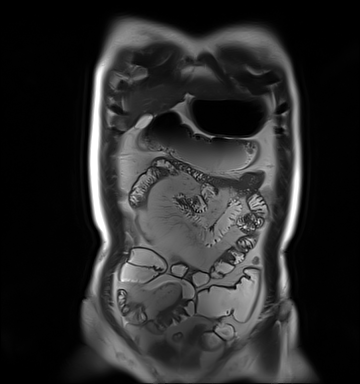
Coronal T2-weighted single-shot (HASTE) MR enterography.
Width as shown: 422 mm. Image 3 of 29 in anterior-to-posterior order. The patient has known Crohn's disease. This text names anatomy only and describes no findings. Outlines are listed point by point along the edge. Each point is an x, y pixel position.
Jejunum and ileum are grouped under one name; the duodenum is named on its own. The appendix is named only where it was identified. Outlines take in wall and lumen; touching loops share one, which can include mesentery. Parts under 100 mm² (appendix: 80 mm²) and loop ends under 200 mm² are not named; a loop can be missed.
Bowel segments:
- Stomach: outline 243,97 260,97 266,104 267,115 265,121 261,128 252,134 208,134 200,130 190,118 189,104 195,98 224,100 240,99
- Small intestine (jejunum and ileum): outline 165,155 171,156 174,160 185,163 211,176 237,179 246,172 264,171 265,178 259,190 265,199 269,212 262,226 257,230 258,238 256,244 246,254 244,260 238,263 233,270 223,277 212,278 206,284 196,290 194,298 196,313 184,321 168,326 162,332 154,333 143,325 130,323 122,315 116,298 117,290 124,289 127,292 127,300 141,303 144,306 147,318 154,320 160,311 178,300 181,289 180,284 167,283 149,291 139,288 143,284 121,282 119,280 119,269 115,270 114,268 124,254 125,233 130,238 131,248 133,243 130,233 123,229 124,215 118,205 121,206 125,213 132,215 133,221 136,211 130,206 127,195 124,200 119,201 117,194 121,189 127,195 137,177 150,165 151,161 156,157, excluding the area inside outline 182,172 199,183 199,192 189,197 179,192 171,196 171,201 180,212 184,213 185,216 194,223 197,222 207,210 208,201 215,197 220,189 227,188 235,193 235,196 229,200 224,211 214,222 203,227 201,240 207,248 214,246 234,224 243,234 235,240 233,245 226,248 213,261 208,270 192,266 181,256 173,255 169,258 169,260 173,262 169,266 168,271 168,263 161,254 152,248 138,245 139,234 137,231 147,242 150,243 152,241 141,229 137,210 148,209 149,194 155,184 169,176 177,176 and outline 243,197 245,200 245,203 249,211 244,214 241,214 242,204 239,198 242,198; outline 220,321 229,323 234,327 234,336 224,341 215,348 204,348 199,342 200,336 205,331 211,330
- Transverse colon: outline 169,110 177,112 182,121 196,133 256,141 259,145 259,153 256,160 248,167 240,170 208,172 197,166 175,159 162,150 141,149 136,143 137,135 153,117
- Descending colon: outline 255,255 257,255 259,259 259,264 256,266 259,267 261,270 261,281 258,284 250,282 243,275 245,267 249,265 253,267 256,265 251,262
- Sigmoid colon: outline 242,275 254,285 258,285 261,282 257,302 251,315 245,322 238,322 231,315 219,319 210,319 197,314 195,309 197,291 212,284 231,286